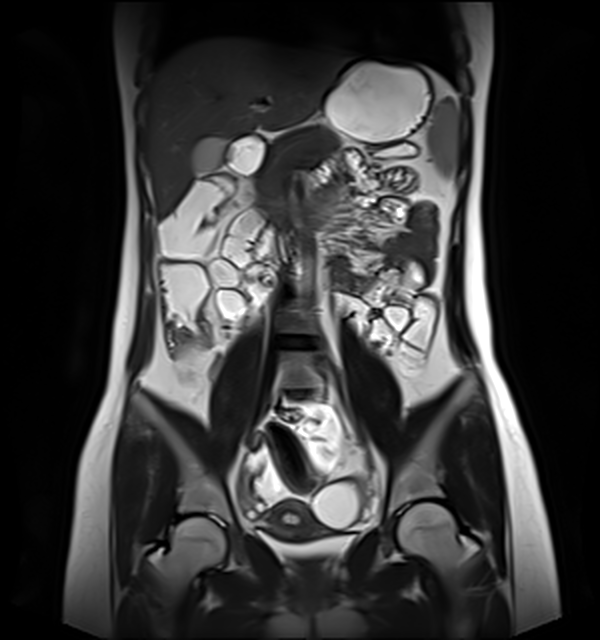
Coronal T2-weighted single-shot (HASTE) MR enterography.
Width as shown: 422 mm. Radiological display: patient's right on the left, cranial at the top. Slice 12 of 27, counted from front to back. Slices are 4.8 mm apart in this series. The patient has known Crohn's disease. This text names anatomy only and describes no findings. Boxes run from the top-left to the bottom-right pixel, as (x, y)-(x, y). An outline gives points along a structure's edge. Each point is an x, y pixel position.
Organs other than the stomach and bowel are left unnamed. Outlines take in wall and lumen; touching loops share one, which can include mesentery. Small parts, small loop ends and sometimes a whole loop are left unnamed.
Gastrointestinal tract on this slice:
- Stomach: box (322, 60)-(435, 145)
- Duodenum: box (224, 134)-(269, 177); outline (340, 186) (347, 188) (351, 196) (355, 219) (345, 229) (332, 233) (311, 251) (300, 253) (295, 263) (284, 263) (279, 269) (262, 265) (276, 239) (276, 226) (282, 232) (294, 226) (304, 230) (323, 226) (336, 209) (334, 192)
- Small intestine: outline (190, 322) (194, 324) (205, 322) (211, 328) (211, 345) (209, 347) (202, 347) (194, 343) (196, 332); box (208, 208)-(277, 329); outline (258, 430) (271, 454) (273, 467) (285, 486) (275, 505) (268, 505) (254, 497) (250, 489) (250, 476) (242, 469) (242, 458); outline (280, 402) (292, 406) (327, 402) (337, 410) (347, 437) (341, 444) (339, 461) (329, 473) (316, 469) (304, 447) (304, 440) (281, 419) (274, 417) (274, 408); outline (348, 146) (359, 148) (368, 164) (375, 164) (382, 170) (392, 166) (407, 166) (415, 170) (421, 176) (421, 185) (407, 201) (413, 204) (420, 198) (431, 198) (437, 204) (439, 214) (439, 243) (433, 260) (435, 277) (423, 293) (413, 298) (411, 321) (395, 338) (389, 355) (380, 355) (343, 317) (334, 317) (330, 313) (332, 270) (328, 262) (338, 256) (349, 256) (351, 271) (365, 274) (366, 266) (379, 260) (382, 254) (354, 243) (360, 230) (376, 244) (381, 244) (396, 232) (406, 231) (401, 223) (368, 221) (364, 210) (352, 201) (348, 188) (339, 181) (334, 181) (329, 187) (312, 187) (308, 183) (306, 168) (310, 164) (324, 158) (337, 158)
- Appendix: outline (216, 352) (221, 352) (223, 354) (223, 359) (221, 360) (221, 367) (213, 374) (210, 381) (208, 379) (208, 370) (212, 363) (212, 354) (215, 354)
- Cecum: box (162, 312)-(195, 359)
- Ascending colon: outline (204, 172) (231, 172) (239, 180) (239, 187) (231, 201) (219, 210) (219, 219) (211, 228) (217, 239) (205, 263) (213, 289) (205, 302) (203, 319) (196, 319) (178, 315) (175, 311) (162, 313) (156, 269) (160, 257) (156, 247) (156, 222) (180, 201) (190, 182)
- Descending colon: box (372, 140)-(419, 161); outline (424, 292) (433, 292) (439, 298) (437, 327) (425, 365) (417, 375) (404, 377) (400, 371) (398, 336) (412, 321) (414, 298)
- Sigmoid colon: outline (272, 420) (279, 420) (289, 428) (307, 450) (315, 469) (328, 482) (342, 476) (355, 476) (359, 480) (361, 507) (351, 525) (328, 525) (316, 515) (311, 497) (294, 493) (282, 481) (262, 437) (264, 426)